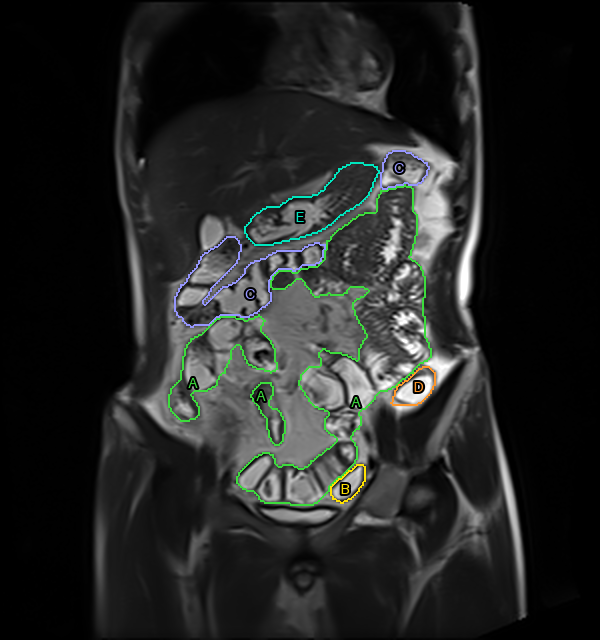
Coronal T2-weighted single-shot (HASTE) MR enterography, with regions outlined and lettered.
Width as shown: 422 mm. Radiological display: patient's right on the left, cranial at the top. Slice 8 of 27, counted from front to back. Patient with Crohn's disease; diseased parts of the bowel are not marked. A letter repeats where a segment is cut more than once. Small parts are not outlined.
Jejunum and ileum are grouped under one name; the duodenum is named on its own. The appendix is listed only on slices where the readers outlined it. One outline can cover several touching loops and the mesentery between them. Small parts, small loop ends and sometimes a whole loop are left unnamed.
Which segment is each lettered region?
A: small bowel
B: sigmoid colon
C: transverse colon
D: descending colon
E: stomach